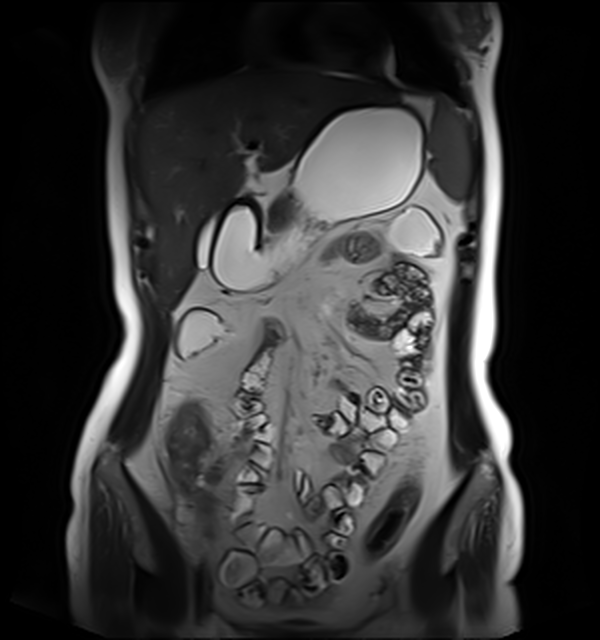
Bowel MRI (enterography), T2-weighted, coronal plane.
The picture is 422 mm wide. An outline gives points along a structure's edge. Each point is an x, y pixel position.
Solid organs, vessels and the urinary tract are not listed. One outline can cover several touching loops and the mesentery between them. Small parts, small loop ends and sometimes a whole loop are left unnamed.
Gastrointestinal tract on this slice:
- Stomach: outline 372,104 413,106 425,124 425,165 415,191 401,205 385,213 350,219 326,229 309,246 299,263 261,291 236,293 218,285 208,269 208,254 214,226 222,210 236,200 249,200 261,210 264,240 287,232 296,219 296,202 290,193 290,172 296,158 330,116 346,108
- Small intestine: outline 396,260 407,260 421,266 429,276 433,292 435,323 431,330 431,345 435,350 435,363 425,374 427,405 413,416 407,431 385,452 387,461 383,469 367,484 361,505 351,510 355,529 343,550 349,560 349,571 343,579 333,582 339,590 337,595 321,607 282,609 277,605 266,605 261,609 248,609 238,601 235,591 224,589 214,578 216,558 228,546 242,545 234,535 232,519 236,499 234,478 246,465 242,458 254,442 242,435 242,422 232,413 232,400 240,385 240,372 262,341 260,324 266,318 275,318 281,322 285,334 273,350 273,361 261,394 265,411 279,430 279,441 265,489 253,498 253,511 249,517 266,526 277,526 288,534 294,528 301,528 309,536 313,551 323,556 328,551 322,541 322,534 330,529 328,512 324,511 313,519 304,513 294,491 294,470 301,468 317,492 346,469 330,453 330,446 338,440 333,435 322,433 312,419 314,414 329,414 336,409 342,393 336,382 355,392 362,400 372,386 381,386 391,394 398,385 396,372 400,366 392,344 362,337 348,327 348,312 354,304 378,318 396,311 397,301 380,297 370,289 370,282 380,272 389,270, not counting the area inside outline 262,560 264,562 277,564 278,566 295,566 297,568 297,577 293,581 290,581 281,575 276,575 269,579 260,579; outline 352,232 369,232 377,240 381,249 371,261 350,263 343,257 334,257 329,261 322,259 324,250 334,240
- Cecum: outline 170,440 195,440 207,446 199,477 189,491 184,491 178,480 170,475 166,459 166,444
- Ascending colon: outline 186,400 197,400 209,412 209,433 213,436 211,443 164,437 166,426 174,419 178,406
- Transverse colon: outline 192,306 213,310 223,320 225,333 213,345 182,363 174,355 172,336 176,333 180,316; outline 412,204 429,210 441,226 445,234 441,255 392,255 382,249 374,237 374,232 384,222
- Sigmoid colon: outline 408,470 405,479 410,484 419,484 423,480 421,505 395,545 375,563 366,563 360,555 362,534 388,503 396,482